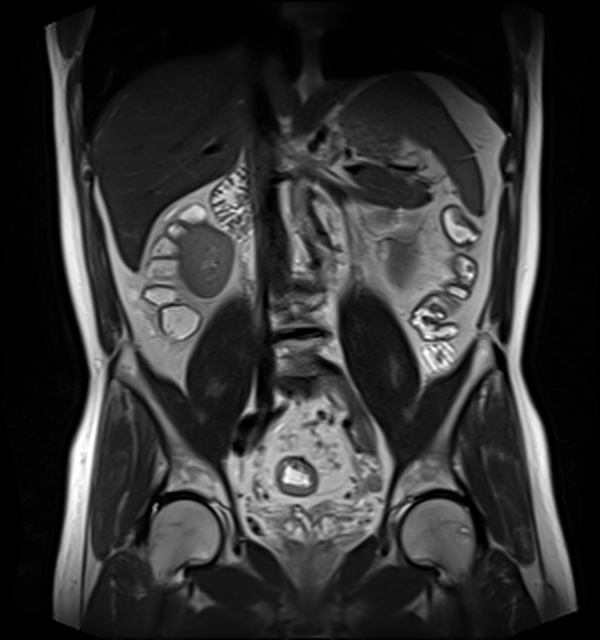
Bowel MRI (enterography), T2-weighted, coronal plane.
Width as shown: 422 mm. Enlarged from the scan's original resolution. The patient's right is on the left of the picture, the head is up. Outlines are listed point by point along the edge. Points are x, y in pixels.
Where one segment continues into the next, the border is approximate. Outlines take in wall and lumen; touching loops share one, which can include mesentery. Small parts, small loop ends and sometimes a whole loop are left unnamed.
This slice shows the stomach on the patient's left, the duodenum on the patient's right, the small bowel on the patient's left, the cecum on the patient's right, the ascending colon on the patient's right, the descending colon on the patient's left and the sigmoid colon.
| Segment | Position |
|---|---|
| stomach | outline 350,116 375,120 391,128 401,140 397,155 389,161 374,161 358,155 340,133 342,122 |
| duodenum | outline 240,162 245,162 249,168 249,199 255,228 249,243 238,243 218,227 208,201 212,188 |
| small bowel | outline 436,342 451,342 455,346 453,359 441,371 432,371 426,367 420,355 422,348 |
| cecum | outline 170,302 177,302 182,306 191,304 203,318 199,331 179,345 168,343 156,323 160,308 |
| ascending colon | outline 186,202 203,202 205,219 190,225 187,233 179,240 177,271 169,280 179,297 156,311 151,303 142,299 140,291 150,281 144,275 150,244 162,231 170,216 |
| descending colon | outline 456,252 465,252 477,262 477,277 471,295 447,318 457,326 457,333 451,341 424,341 410,325 410,312 426,294 441,290 452,277 448,260; outline 446,204 457,204 479,228 481,235 469,249 458,249 446,239 440,225 440,210 |
| sigmoid colon | outline 284,456 303,456 317,470 319,483 311,495 296,497 278,489 276,464 |